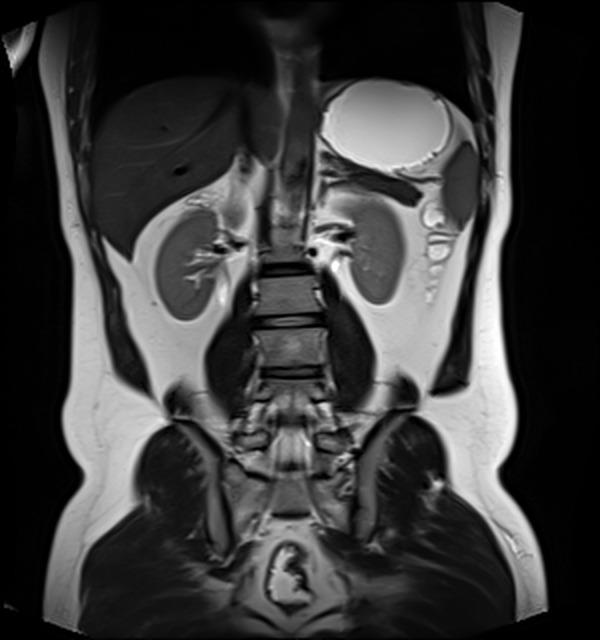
Bowel MRI (enterography), T2-weighted, coronal plane.
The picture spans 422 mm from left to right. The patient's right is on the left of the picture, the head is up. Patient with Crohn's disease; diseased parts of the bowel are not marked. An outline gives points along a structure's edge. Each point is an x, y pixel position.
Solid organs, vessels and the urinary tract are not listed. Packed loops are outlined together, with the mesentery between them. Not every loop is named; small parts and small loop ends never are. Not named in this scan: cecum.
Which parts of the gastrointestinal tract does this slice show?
The slice passes through the stomach to the left of the midline, the duodenum to the right of the midline, the descending colon to the left of the midline and the rectum.
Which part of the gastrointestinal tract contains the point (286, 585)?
Rectum.
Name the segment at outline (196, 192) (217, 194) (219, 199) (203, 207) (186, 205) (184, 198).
Duodenum.
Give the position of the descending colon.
Outline (426, 198) (439, 198) (447, 215) (461, 224) (453, 251) (435, 280) (435, 293) (431, 299) (426, 297) (428, 286) (432, 283) (432, 274) (428, 269) (430, 264) (424, 255) (426, 228) (420, 223) (420, 208).
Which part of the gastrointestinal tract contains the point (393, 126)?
Stomach.